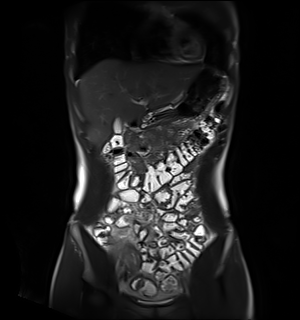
Coronal T2-weighted single-shot (HASTE) MR enterography.
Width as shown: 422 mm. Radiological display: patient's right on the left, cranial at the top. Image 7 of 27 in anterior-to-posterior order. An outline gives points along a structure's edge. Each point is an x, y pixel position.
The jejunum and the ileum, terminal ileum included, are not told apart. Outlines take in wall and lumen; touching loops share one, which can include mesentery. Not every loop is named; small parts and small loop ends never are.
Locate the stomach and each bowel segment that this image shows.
The stomach occupies outline 204,69 210,69 218,74 222,79 225,80 225,85 217,102 200,120 175,122 162,125 155,124 151,128 146,129 139,128 138,124 141,121 141,116 145,110 150,110 165,104 181,102 189,87 197,79 200,72.
The small intestine (jejunum and ileum) lies in 2 separate regions: outline 186,167 187,170 191,170 193,172 194,187 192,191 198,198 197,203 200,210 201,221 200,224 195,228 193,234 183,248 160,260 152,274 144,274 145,277 154,281 157,286 157,293 152,297 147,297 138,291 133,290 129,285 131,280 139,273 139,269 137,268 136,271 131,276 131,273 123,260 122,251 124,249 119,246 114,247 106,243 108,239 110,240 113,238 120,243 123,241 129,242 134,249 138,238 132,229 132,224 136,217 133,213 126,215 129,226 122,228 119,228 114,224 111,224 110,226 105,223 104,216 106,214 106,206 110,199 116,194 118,189 121,191 131,189 140,194 154,193 162,185 168,182 173,176 181,173, excluding the area inside outline 152,200 154,200 154,201 156,204 156,206 155,206 151,202 and outline 153,221 154,222 154,223 152,225 151,229 153,232 153,234 152,235 151,238 149,238 148,237 149,236 149,230 145,226 143,226 142,224 143,224 144,223 150,223; outline 186,126 189,127 191,130 182,135 177,140 173,136 169,138 171,141 171,143 174,143 174,144 171,147 166,156 155,165 149,165 144,172 138,172 134,164 127,159 127,144 125,140 125,133 128,128 135,132 140,132 142,130 147,129 155,129 158,132 158,134 161,136 163,142 159,143 157,145 151,145 151,151 153,152 167,148 165,145 165,140 168,138 164,134 166,129 176,127 181,128.
The cecum is seen at outline 99,236 101,236 103,238 105,237 107,239 105,241 105,244 102,244 97,239.
The ascending colon occupies outline 101,215 104,217 104,223 111,228 110,236 93,236 93,226 98,221.
Transverse colon: outline 220,100 224,100 225,102 225,111 222,121 218,125 212,141 203,154 198,156 181,172 173,175 168,181 162,184 154,192 140,193 131,188 121,190 117,187 113,179 113,166 109,162 104,161 101,155 101,147 109,138 110,134 115,133 124,137 125,146 123,149 126,152 126,159 133,164 136,173 143,174 149,166 155,166 162,161 182,136 196,129 198,122 203,119.
The sigmoid colon lies at outline 201,224 204,225 207,229 208,237 204,243 204,247 200,255 189,266 187,270 175,275 178,280 178,285 174,290 168,292 163,291 160,288 160,283 156,281 153,276 153,273 157,269 159,262 183,249 194,234 196,228.